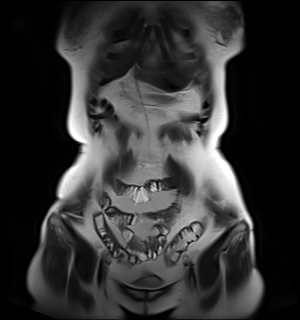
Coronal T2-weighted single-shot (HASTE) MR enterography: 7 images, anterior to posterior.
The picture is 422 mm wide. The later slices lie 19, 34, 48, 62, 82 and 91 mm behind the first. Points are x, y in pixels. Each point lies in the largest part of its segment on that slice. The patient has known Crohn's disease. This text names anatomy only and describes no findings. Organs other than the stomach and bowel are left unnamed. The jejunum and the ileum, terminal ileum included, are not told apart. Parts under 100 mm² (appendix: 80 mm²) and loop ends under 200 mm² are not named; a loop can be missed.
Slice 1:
Stomach (178, 80), small bowel (145, 198), transverse colon (109, 112), sigmoid colon (179, 243).
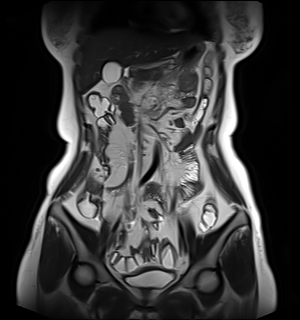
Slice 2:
Stomach (172, 67), duodenum (125, 78), small bowel (192, 175), appendix (100, 213), cecum (87, 208), ascending colon (91, 184), transverse colon (199, 113), sigmoid colon (210, 215).
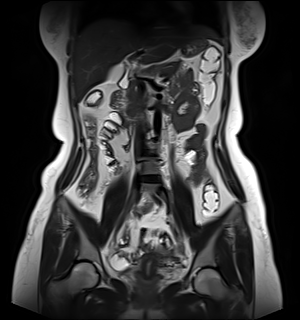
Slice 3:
Stomach (194, 48), duodenum (123, 83), small bowel (189, 155), cecum (83, 193), ascending colon (90, 178), transverse colon (210, 63), descending colon (209, 185), sigmoid colon (211, 204).
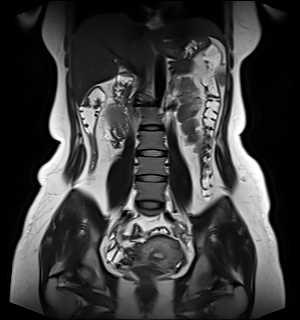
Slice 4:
Stomach (184, 48), duodenum (122, 79), small bowel (198, 102), ascending colon (89, 116), transverse colon (97, 95), descending colon (210, 114), sigmoid colon (137, 233).
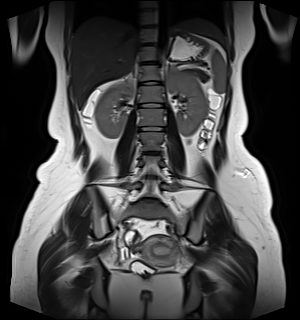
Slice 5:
Stomach (185, 47), small bowel (124, 252), ascending colon (87, 113), transverse colon (94, 96), descending colon (205, 135), sigmoid colon (130, 237), rectum (138, 267).
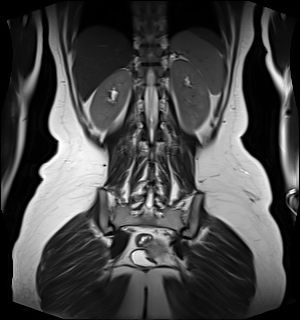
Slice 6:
Sigmoid colon (142, 239), rectum (141, 257).
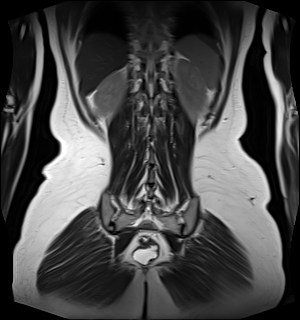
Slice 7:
Sigmoid colon (144, 240), rectum (144, 255).
Summary: stomach on slices 1, 2, 3, 4 and 5; duodenum on slices 2, 3 and 4; small bowel on slices 1, 2, 3, 4 and 5; appendix on slice 2; cecum on slices 2 and 3; ascending colon on slices 2, 3, 4 and 5; transverse colon on slices 1, 2, 3, 4 and 5; descending colon on slices 3, 4 and 5; sigmoid colon on slices 1, 2, 3, 4, 5, 6 and 7; rectum on slices 5, 6 and 7.